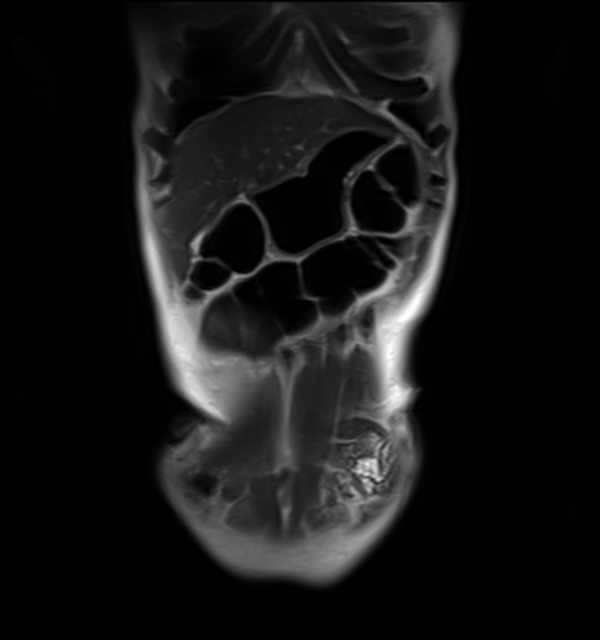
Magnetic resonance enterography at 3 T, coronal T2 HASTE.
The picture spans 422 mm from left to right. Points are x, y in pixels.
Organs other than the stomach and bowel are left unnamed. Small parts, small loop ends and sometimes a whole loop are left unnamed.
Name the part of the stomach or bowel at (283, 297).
Transverse colon.
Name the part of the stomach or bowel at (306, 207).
Stomach.
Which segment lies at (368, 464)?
Small intestine.
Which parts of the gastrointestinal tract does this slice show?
Seen on this image: the stomach, the small intestine on the left side and the transverse colon on both sides.